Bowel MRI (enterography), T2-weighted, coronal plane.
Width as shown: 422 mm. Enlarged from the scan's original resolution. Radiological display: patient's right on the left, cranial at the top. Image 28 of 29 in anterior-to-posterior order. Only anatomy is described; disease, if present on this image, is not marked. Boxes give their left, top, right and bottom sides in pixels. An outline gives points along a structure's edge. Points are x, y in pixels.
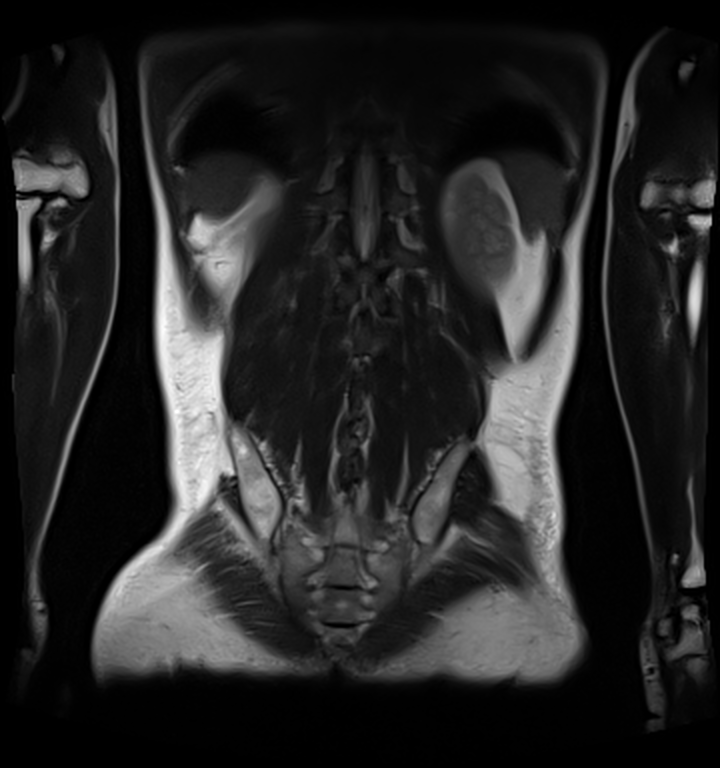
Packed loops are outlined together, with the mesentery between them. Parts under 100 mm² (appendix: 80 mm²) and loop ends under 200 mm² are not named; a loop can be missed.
None of the segments from stomach to rectum is seen here.